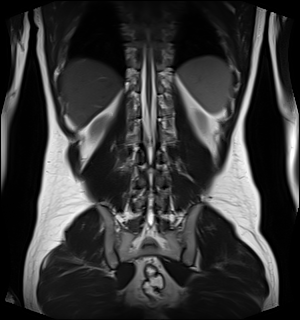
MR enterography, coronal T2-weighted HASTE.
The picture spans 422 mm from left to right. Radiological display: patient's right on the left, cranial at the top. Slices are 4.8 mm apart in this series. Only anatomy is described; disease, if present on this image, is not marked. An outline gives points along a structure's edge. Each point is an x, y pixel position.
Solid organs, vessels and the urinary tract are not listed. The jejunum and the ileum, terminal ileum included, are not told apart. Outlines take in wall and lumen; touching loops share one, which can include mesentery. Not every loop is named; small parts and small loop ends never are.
Seen on this image: the sigmoid colon and the rectum.
The sigmoid colon occupies outline (147, 264) (151, 264) (152, 265) (155, 266) (157, 268) (157, 269) (155, 269) (154, 270) (143, 270) (145, 265) (146, 265).
The rectum is seen at outline (155, 270) (157, 270) (164, 277) (165, 286) (161, 290) (162, 298) (157, 301) (152, 301) (144, 294) (141, 284) (145, 278) (143, 271).